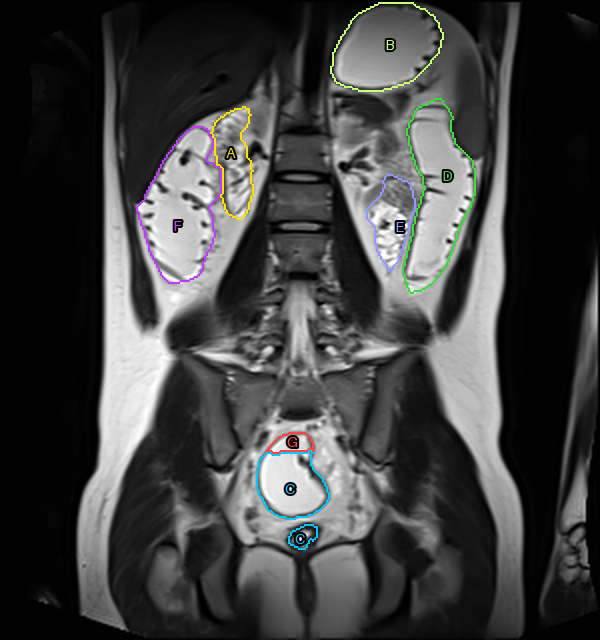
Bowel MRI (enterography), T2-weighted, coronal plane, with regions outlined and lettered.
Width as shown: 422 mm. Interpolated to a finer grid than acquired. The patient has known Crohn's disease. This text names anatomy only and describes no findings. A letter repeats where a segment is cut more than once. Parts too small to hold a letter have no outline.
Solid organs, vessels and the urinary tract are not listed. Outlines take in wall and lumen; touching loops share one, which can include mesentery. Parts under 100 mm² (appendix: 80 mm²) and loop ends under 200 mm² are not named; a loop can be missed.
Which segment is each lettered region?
A: duodenum
B: stomach
C: rectum
D: descending colon
E: jejunum/ileum
F: ascending colon
G: sigmoid colon